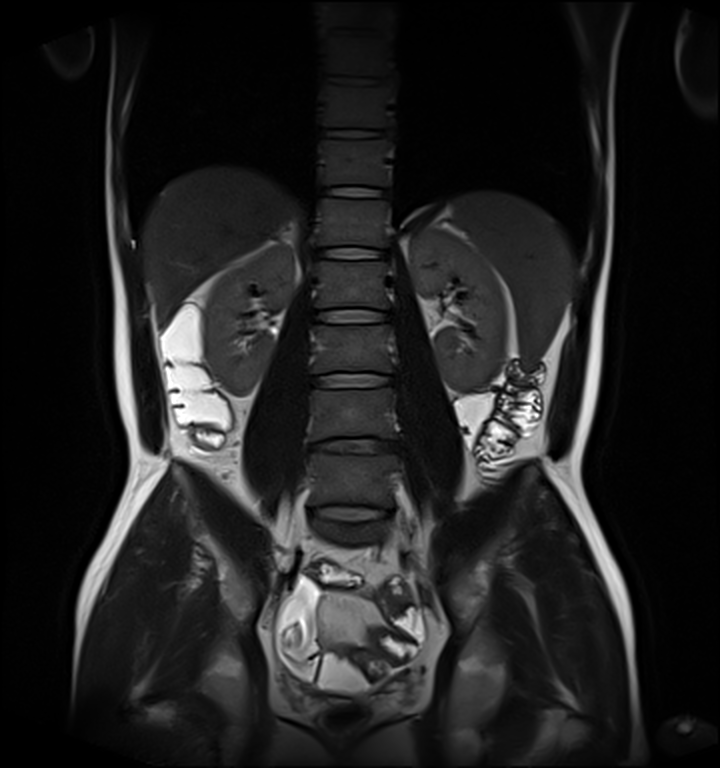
Magnetic resonance enterography at 3 T, coronal T2 HASTE.
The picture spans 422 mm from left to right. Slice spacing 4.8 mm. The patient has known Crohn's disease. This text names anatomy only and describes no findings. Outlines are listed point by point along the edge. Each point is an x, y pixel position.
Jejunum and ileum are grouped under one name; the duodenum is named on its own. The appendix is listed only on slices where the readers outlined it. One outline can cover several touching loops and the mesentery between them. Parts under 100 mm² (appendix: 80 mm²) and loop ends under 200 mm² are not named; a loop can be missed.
Seen on this image: the small intestine (jejunum and ileum) on both sides of the midline, the ascending colon on the patient's right, the descending colon on the patient's left, the sigmoid colon and the rectum.
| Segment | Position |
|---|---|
| small intestine (jejunum and ileum) | outline 316,558 331,558 344,570 357,572 363,578 357,589 321,590 315,610 321,647 333,650 338,646 365,646 391,666 383,679 353,695 334,695 298,679 276,653 274,622 278,608 296,578; outline 518,360 528,368 536,364 545,366 545,377 539,386 543,415 529,437 517,440 507,467 491,477 484,477 476,469 476,444 498,411 498,396 506,383 506,366 |
| ascending colon | outline 186,300 197,302 203,310 205,367 231,402 235,414 235,425 227,434 225,445 211,453 194,447 178,429 164,395 158,334 |
| descending colon | outline 500,372 505,374 505,381 497,390 495,409 485,422 473,451 468,451 454,415 452,400 458,394 487,388 |
| sigmoid colon | outline 394,574 405,580 413,603 423,612 427,622 427,637 421,649 413,659 397,669 377,651 366,647 368,640 364,637 364,630 370,624 388,625 378,606 364,596 |
| rectum | outline 348,702 365,704 371,710 371,717 353,737 338,743 318,727 316,716 330,706 |